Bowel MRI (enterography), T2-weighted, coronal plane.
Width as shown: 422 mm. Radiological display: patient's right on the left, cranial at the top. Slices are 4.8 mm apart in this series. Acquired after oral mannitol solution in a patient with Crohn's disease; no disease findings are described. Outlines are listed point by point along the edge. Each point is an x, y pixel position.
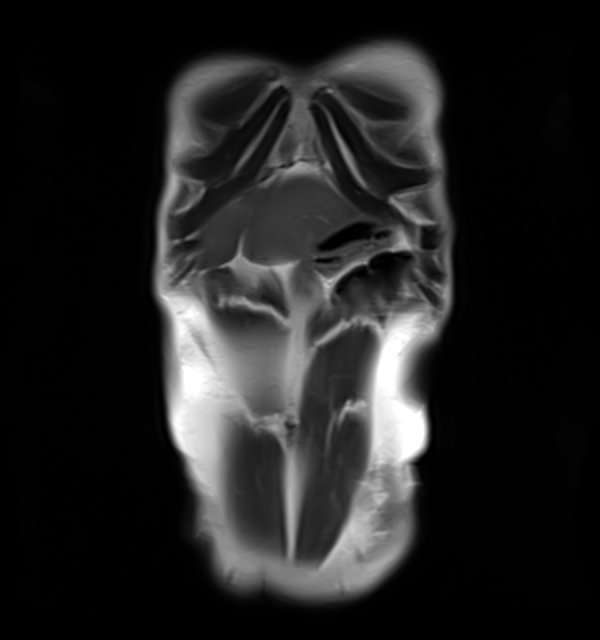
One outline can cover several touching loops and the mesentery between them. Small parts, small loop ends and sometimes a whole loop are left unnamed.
The slice passes through the stomach and the transverse colon to the left of the midline.
Stomach: outline (364, 214) (375, 216) (386, 232) (395, 232) (397, 243) (356, 259) (339, 275) (324, 279) (323, 299) (294, 299) (290, 289) (290, 270) (302, 261) (308, 248) (334, 228).
The transverse colon occupies outline (384, 250) (411, 250) (415, 254) (413, 275) (401, 284) (397, 297) (386, 301) (374, 295) (359, 307) (338, 301) (334, 297) (334, 286) (340, 276).